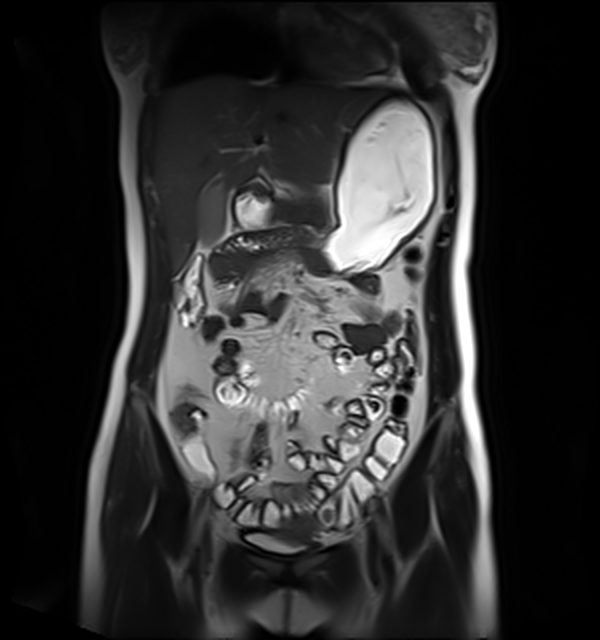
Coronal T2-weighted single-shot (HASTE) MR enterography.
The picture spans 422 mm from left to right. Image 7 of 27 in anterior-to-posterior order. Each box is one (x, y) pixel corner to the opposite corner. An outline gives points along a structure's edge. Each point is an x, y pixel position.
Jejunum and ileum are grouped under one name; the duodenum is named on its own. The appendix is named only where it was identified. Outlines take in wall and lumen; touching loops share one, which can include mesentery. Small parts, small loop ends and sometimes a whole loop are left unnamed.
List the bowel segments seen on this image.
Seen on this image: the stomach on both sides, the small intestine on both sides, the appendix on the right side, the cecum on the right side, the transverse colon on both sides and the sigmoid colon on the left side.
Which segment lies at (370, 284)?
Small intestine.
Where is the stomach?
Box (232, 182) to (277, 229); box (314, 94) to (437, 275).
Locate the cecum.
Box (170, 402) to (189, 433).
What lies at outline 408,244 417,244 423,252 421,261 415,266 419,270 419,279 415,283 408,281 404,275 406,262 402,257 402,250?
Transverse colon.